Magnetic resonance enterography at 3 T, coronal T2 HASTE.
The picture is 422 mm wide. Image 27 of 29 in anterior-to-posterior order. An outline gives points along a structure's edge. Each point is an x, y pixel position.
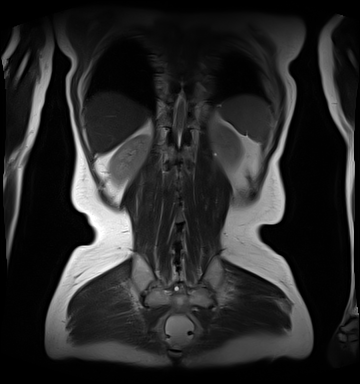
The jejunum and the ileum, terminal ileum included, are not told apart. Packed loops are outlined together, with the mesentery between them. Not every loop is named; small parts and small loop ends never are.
The slice passes through the rectum.
Rectum: outline 174,313 185,313 195,323 189,343 180,349 172,349 165,344 164,322 169,315.